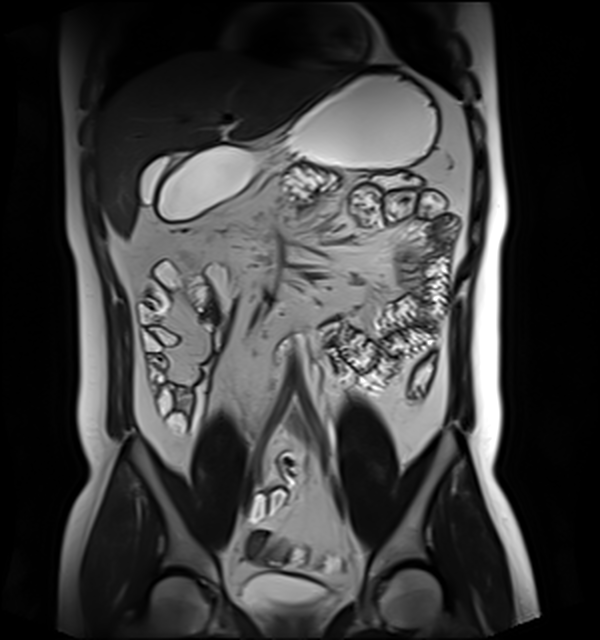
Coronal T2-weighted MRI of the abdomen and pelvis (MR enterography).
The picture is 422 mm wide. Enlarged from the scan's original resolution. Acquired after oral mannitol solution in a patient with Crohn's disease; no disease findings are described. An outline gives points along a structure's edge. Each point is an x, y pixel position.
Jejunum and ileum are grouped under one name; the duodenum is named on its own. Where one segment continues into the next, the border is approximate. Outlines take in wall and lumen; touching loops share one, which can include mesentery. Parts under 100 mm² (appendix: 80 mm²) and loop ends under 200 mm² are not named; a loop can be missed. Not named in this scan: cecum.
The stomach occupies outline 368,70 405,72 421,82 435,98 441,112 441,133 435,149 423,161 407,169 379,173 284,161 268,167 243,193 220,203 197,219 166,223 154,213 152,198 160,176 184,156 218,142 265,146 312,102 352,76.
Small intestine, 5 separate parts: outline 160,258 171,258 184,280 201,272 213,300 213,307 217,310 215,329 208,333 200,325 198,314 194,311 186,290 180,287 173,295 171,291 167,292 171,298 171,309 155,326 165,326 181,336 181,343 177,347 164,345 163,353 169,364 169,381 178,386 193,384 193,401 185,435 176,435 166,427 156,409 156,402 150,397 144,354 136,329 136,304 146,299 144,288 148,285 148,272 152,264; outline 284,450 289,450 297,460 295,485 289,490 289,499 273,515 268,515 259,523 250,523 246,519 246,512 252,496 260,490 269,490 284,483 276,467 276,456; outline 290,334 299,334 301,339 285,348 283,359 277,367 274,367 272,356 276,353 276,346 282,338; outline 294,164 331,168 341,174 343,183 333,193 320,193 313,205 290,203 280,189 280,180 282,174; outline 364,180 378,190 435,188 447,196 449,211 461,218 449,272 449,303 445,315 439,320 435,347 402,359 401,369 375,397 336,381 330,368 322,365 324,350 322,338 318,335 318,324 339,314 375,340 374,316 388,302 408,291 398,279 396,265 396,258 412,247 406,239 408,220 385,229 368,229 360,227 348,213 348,192.
The ascending colon lies at outline 208,262 223,262 227,266 229,289 239,294 239,303 227,345 219,354 219,361 211,371 207,367 198,371 196,364 205,360 210,353 218,313 202,277 202,270.
The transverse colon occupies outline 400,170 411,170 425,176 429,185 425,189 378,189 368,183 372,174.
The descending colon lies at outline 434,348 437,348 437,369 431,387 419,405 410,405 406,401 406,382 410,379 410,372 414,364.
The sigmoid colon appears in 2 parts: outline 252,528 269,528 273,532 270,542 277,542 285,536 290,544 307,544 311,548 309,565 305,569 298,569 293,563 285,567 246,563 242,559 242,542 244,534; outline 326,550 333,550 343,556 349,569 345,573 318,571 314,564.